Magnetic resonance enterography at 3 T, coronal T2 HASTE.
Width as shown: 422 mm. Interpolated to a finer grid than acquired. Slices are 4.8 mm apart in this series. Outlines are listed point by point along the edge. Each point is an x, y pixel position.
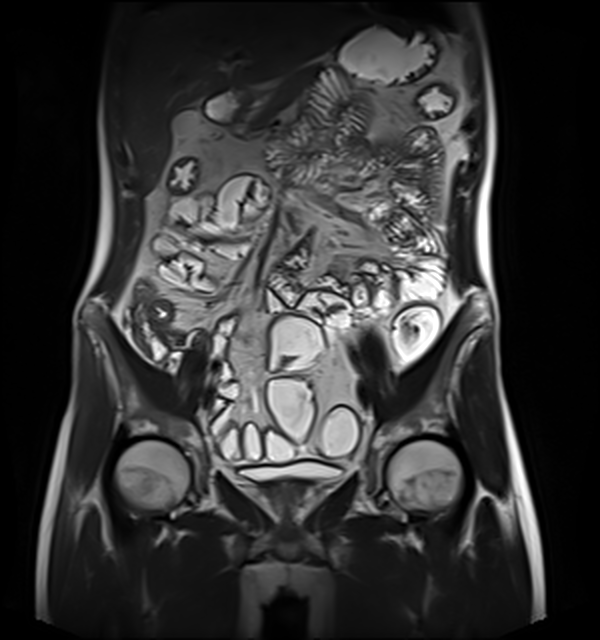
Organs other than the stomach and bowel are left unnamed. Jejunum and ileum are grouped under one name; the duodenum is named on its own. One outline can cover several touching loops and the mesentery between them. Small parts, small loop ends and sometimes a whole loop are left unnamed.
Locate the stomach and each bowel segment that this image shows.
This slice shows the stomach on both sides of the midline, the duodenum, the small intestine on both sides of the midline, the cecum to the right of the midline, the ascending colon to the right of the midline, the transverse colon to the left of the midline, the descending colon to the left of the midline and the sigmoid colon.
The stomach appears in 2 parts: outline (218, 90) (235, 90) (259, 98) (261, 109) (247, 119) (231, 125) (212, 123) (204, 117) (202, 104); outline (370, 24) (383, 24) (398, 32) (414, 28) (427, 30) (441, 48) (435, 67) (407, 85) (380, 87) (352, 81) (334, 65) (334, 52) (346, 38).
Duodenum: outline (312, 118) (325, 126) (329, 135) (325, 141) (306, 147) (304, 132).
The small intestine appears in 3 parts: outline (154, 298) (165, 298) (175, 306) (171, 325) (184, 332) (192, 328) (211, 330) (220, 316) (230, 312) (239, 314) (239, 323) (229, 340) (227, 352) (241, 382) (241, 395) (233, 404) (231, 419) (236, 424) (255, 422) (260, 430) (266, 424) (271, 426) (293, 446) (293, 461) (272, 461) (264, 457) (253, 463) (238, 463) (220, 455) (214, 438) (208, 433) (214, 386) (208, 375) (206, 358) (201, 353) (188, 353) (177, 375) (166, 373) (150, 361) (157, 362) (168, 353) (168, 346) (148, 313) (146, 302); outline (240, 172) (257, 174) (271, 186) (271, 207) (265, 217) (251, 226) (257, 232) (251, 255) (233, 273) (227, 274) (213, 295) (184, 291) (160, 279) (150, 240) (160, 229) (172, 196) (215, 192) (230, 176); outline (326, 66) (341, 70) (347, 76) (347, 91) (363, 96) (371, 104) (368, 140) (399, 140) (414, 126) (433, 126) (437, 130) (445, 148) (445, 181) (441, 199) (447, 210) (445, 249) (449, 266) (445, 291) (435, 301) (412, 299) (398, 303) (389, 315) (354, 325) (333, 339) (326, 337) (324, 328) (309, 317) (293, 311) (272, 315) (264, 309) (262, 301) (264, 280) (270, 268) (295, 248) (298, 240) (312, 228) (309, 265) (297, 274) (299, 281) (306, 286) (311, 286) (326, 272) (345, 276) (360, 258) (392, 261) (388, 242) (380, 228) (368, 219) (370, 208) (392, 199) (387, 173) (360, 175) (347, 161) (330, 159) (321, 166) (319, 175) (312, 175) (303, 185) (288, 185) (266, 169) (264, 150) (268, 142) (296, 119) (306, 90) (316, 74), minus the area inside outline (312, 118) (329, 132) (323, 142) (323, 149) (317, 151) (304, 145) (304, 132).
Cecum: outline (136, 300) (145, 302) (149, 321) (167, 346) (167, 353) (157, 361) (148, 359) (140, 351) (130, 328) (124, 325) (124, 310).
The ascending colon is seen at outline (178, 156) (195, 156) (199, 160) (199, 181) (191, 193) (170, 195) (166, 189) (166, 172).
Transverse colon: outline (434, 80) (441, 80) (457, 90) (457, 105) (449, 115) (430, 121) (416, 115) (414, 96) (422, 86).
The descending colon occupies outline (412, 302) (429, 302) (437, 306) (443, 319) (429, 347) (411, 361) (402, 361) (396, 357) (390, 341) (392, 318) (402, 306).
The sigmoid colon appears in 2 parts: outline (286, 312) (299, 314) (319, 324) (327, 338) (325, 351) (305, 372) (315, 392) (317, 417) (311, 437) (303, 445) (290, 443) (274, 429) (264, 403) (264, 384) (272, 375) (266, 369) (266, 332) (270, 322); outline (336, 404) (347, 404) (359, 414) (363, 435) (353, 457) (324, 459) (314, 451) (314, 438) (324, 414).